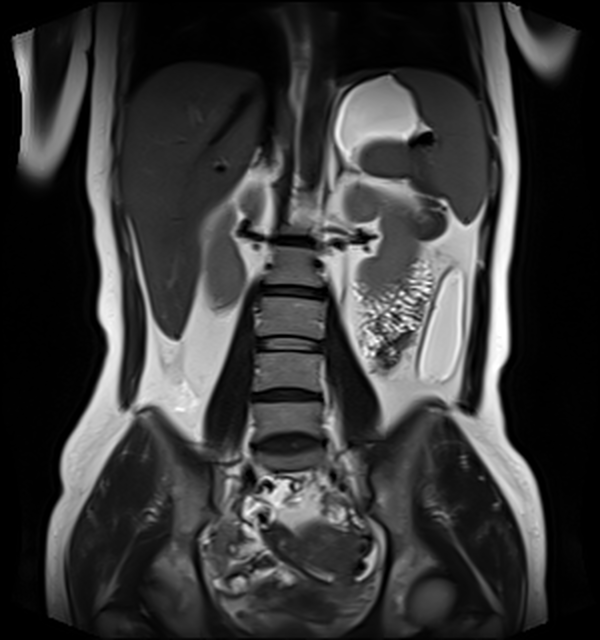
Magnetic resonance enterography at 3 T, coronal T2 HASTE.
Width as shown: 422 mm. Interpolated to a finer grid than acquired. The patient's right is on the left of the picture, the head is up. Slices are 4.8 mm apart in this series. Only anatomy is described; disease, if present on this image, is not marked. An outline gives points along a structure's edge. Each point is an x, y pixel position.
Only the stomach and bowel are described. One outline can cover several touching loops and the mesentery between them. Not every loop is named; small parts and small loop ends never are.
The stomach lies at outline (384, 72) (393, 74) (413, 90) (421, 118) (419, 131) (405, 143) (370, 143) (355, 156) (353, 163) (346, 163) (336, 151) (332, 139) (336, 104) (346, 88).
The small intestine appears in 2 parts: outline (262, 476) (301, 480) (301, 489) (283, 507) (275, 510) (275, 521) (261, 534) (265, 545) (277, 559) (295, 568) (301, 577) (291, 587) (260, 581) (250, 585) (243, 595) (232, 599) (222, 595) (212, 583) (220, 574) (208, 559) (206, 546) (218, 526) (237, 524) (242, 527) (242, 502) (246, 496) (255, 496) (260, 491) (256, 482), excluding the area inside outline (230, 554) (233, 554) (234, 556) (239, 556) (242, 560) (245, 560) (241, 565) (238, 565) (235, 569) (232, 569) (231, 571) (228, 569) (228, 564) (230, 563); outline (414, 262) (429, 264) (433, 272) (433, 291) (415, 341) (403, 350) (395, 367) (380, 375) (372, 371) (372, 360) (362, 355) (358, 345) (360, 314) (354, 290) (377, 294) (393, 288) (404, 281).
The descending colon is seen at outline (450, 266) (461, 268) (465, 274) (463, 351) (457, 371) (449, 381) (443, 385) (426, 385) (420, 383) (414, 373) (416, 352) (438, 280).
The sigmoid colon occupies outline (272, 522) (279, 522) (285, 526) (289, 533) (301, 543) (299, 545) (284, 545) (282, 543) (275, 549) (270, 549) (262, 534).